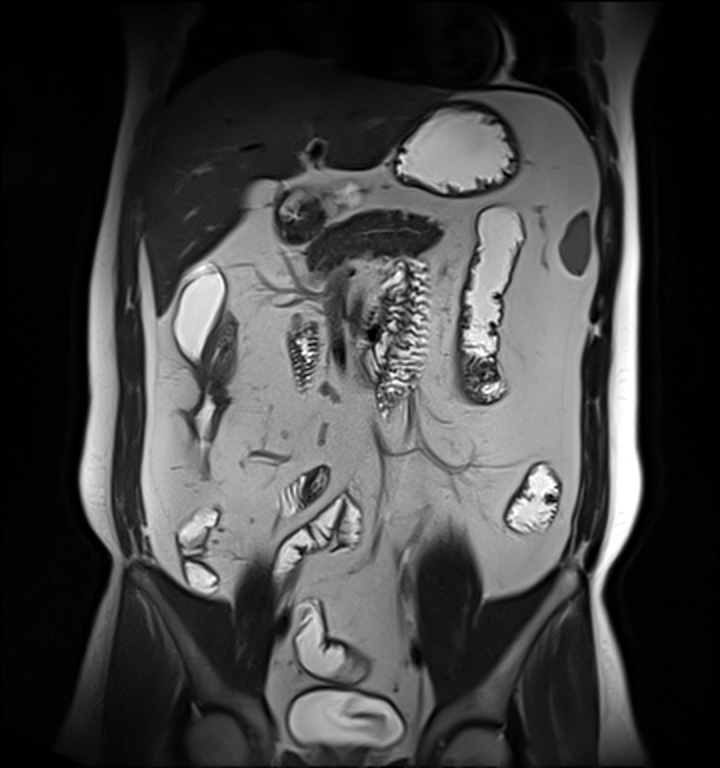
Magnetic resonance enterography at 3 T, coronal T2 HASTE.
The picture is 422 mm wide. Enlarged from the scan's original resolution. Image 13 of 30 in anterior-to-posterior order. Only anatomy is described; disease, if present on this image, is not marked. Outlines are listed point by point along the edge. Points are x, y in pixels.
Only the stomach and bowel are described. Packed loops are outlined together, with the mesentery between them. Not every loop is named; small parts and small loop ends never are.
The slice passes through the stomach on both sides of the midline, the duodenum, the small intestine (jejunum and ileum) on both sides of the midline, the cecum to the right of the midline, the ascending colon to the right of the midline, the descending colon to the left of the midline and the sigmoid colon.
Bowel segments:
- Stomach: outline 350,180 357,182 363,190 361,199 355,207 340,205 337,215 326,215 317,235 296,237 274,221 276,200 288,188 307,188 321,206 324,192 333,194 340,184; outline 456,100 483,102 507,120 519,144 517,175 499,189 471,197 444,197 400,183 392,173 398,144 432,110
- Duodenum: outline 276,224 291,232 296,238 307,236 309,239 303,243 284,243 276,233; outline 396,258 407,258 405,263 409,266 407,319 397,328 397,335 385,350 383,369 377,381 370,383 362,373 360,358 366,346 373,350 380,341 386,260
- Small intestine (jejunum and ileum): outline 202,504 213,504 221,512 213,545 201,560 219,576 219,585 211,593 186,587 174,545 176,526; outline 350,482 361,490 363,531 359,545 351,551 324,549 308,553 297,571 285,583 278,583 272,577 272,562 278,544 334,496 347,490; outline 320,464 331,470 331,481 323,495 299,513 280,517 276,496 298,474; outline 294,314 303,314 319,326 321,355 313,381 305,391 300,391 294,383 286,347 286,334; outline 408,258 423,258 429,266 431,315 427,355 409,403 396,407 384,419 376,409 374,384 384,369 388,346 408,319
- Cecum: outline 230,312 233,321 239,324 233,409 219,422 211,469 202,475 194,465 190,432 182,419 182,412 196,403 198,388 194,372 212,361 216,334
- Ascending colon: outline 194,264 215,264 227,276 223,315 211,342 209,359 195,369 176,351 170,329 170,316 178,303 184,276
- Descending colon: outline 490,204 515,206 523,216 527,237 503,296 507,315 501,328 503,345 497,352 511,395 493,407 470,407 456,389 454,373 458,296 462,272 476,243 476,214; outline 538,462 549,462 555,468 555,475 563,482 563,501 549,529 518,535 500,523 502,506
- Sigmoid colon: outline 306,596 323,600 327,633 332,638 343,640 371,660 371,673 359,685 338,687 312,679 300,669 292,651 292,636 300,625 298,604